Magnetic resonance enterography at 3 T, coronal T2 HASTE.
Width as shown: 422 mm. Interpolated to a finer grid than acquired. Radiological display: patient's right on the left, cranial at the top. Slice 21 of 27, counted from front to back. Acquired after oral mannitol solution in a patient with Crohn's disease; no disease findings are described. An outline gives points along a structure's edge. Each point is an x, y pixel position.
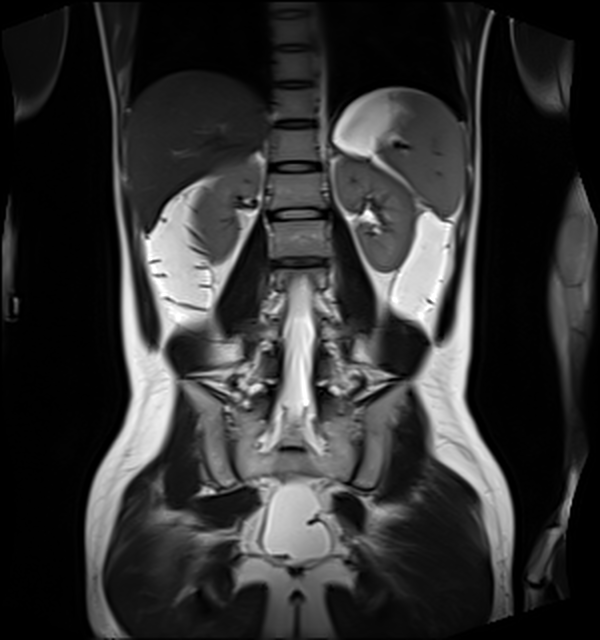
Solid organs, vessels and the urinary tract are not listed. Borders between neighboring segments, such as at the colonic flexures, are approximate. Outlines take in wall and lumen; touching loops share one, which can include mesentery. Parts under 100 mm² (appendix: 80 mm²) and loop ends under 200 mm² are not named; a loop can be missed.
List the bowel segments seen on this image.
Seen on this image: the stomach to the left of the midline, the ascending colon to the right of the midline, the descending colon to the left of the midline, the sigmoid colon and the rectum.
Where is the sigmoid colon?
Outline 288,480 299,480 313,486 319,501 311,497 288,497 281,493 272,493 276,486.
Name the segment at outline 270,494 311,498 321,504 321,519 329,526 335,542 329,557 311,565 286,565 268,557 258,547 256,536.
Rectum.
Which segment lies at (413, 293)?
Descending colon.
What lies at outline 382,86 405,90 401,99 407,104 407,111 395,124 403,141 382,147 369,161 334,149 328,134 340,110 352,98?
Stomach.